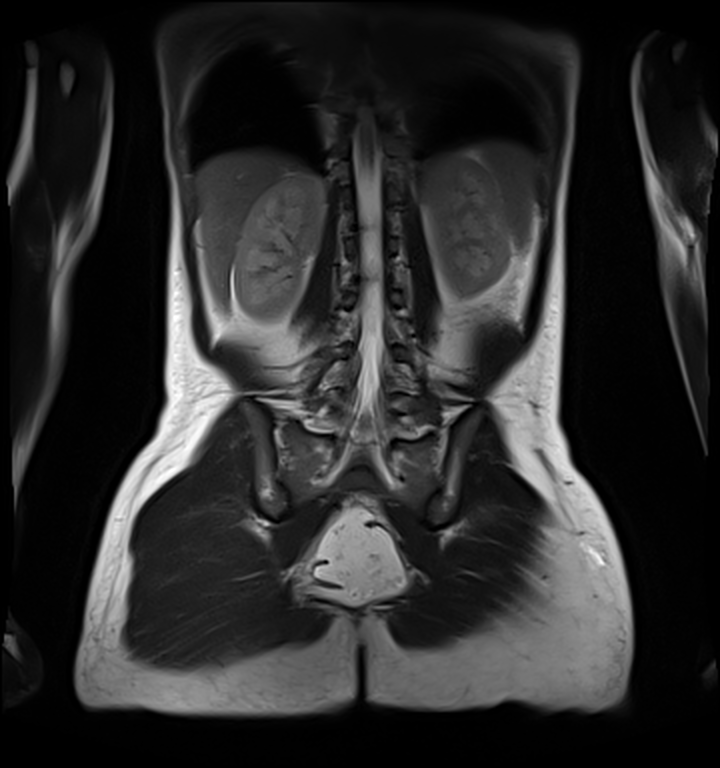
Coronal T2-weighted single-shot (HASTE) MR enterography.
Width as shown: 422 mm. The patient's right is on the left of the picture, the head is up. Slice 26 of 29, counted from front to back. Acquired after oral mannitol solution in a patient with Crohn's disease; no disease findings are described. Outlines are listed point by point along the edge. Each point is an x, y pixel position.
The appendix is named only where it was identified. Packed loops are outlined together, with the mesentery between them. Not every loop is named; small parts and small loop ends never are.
The slice passes through the sigmoid colon and the rectum.
{"sigmoid colon": "outline (350, 502) (363, 502) (375, 512) (375, 517) (341, 527) (326, 527)", "rectum": "outline (372, 518) (377, 518) (399, 544) (409, 576) (407, 589) (395, 599) (372, 601) (361, 607) (344, 607) (312, 595) (308, 591) (314, 585) (312, 556) (320, 534) (326, 528) (341, 528)"}